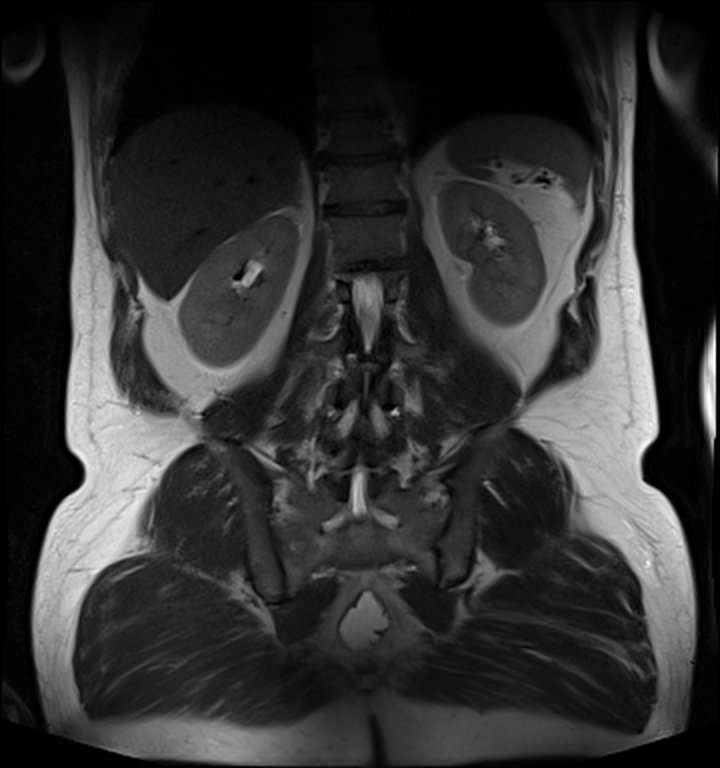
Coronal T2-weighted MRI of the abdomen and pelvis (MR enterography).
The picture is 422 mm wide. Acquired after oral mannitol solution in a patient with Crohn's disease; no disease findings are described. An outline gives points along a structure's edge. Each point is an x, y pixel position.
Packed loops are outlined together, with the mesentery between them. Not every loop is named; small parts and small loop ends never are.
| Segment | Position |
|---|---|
| rectum | outline 362,588 371,588 381,596 393,625 377,647 354,655 336,635 336,622 |